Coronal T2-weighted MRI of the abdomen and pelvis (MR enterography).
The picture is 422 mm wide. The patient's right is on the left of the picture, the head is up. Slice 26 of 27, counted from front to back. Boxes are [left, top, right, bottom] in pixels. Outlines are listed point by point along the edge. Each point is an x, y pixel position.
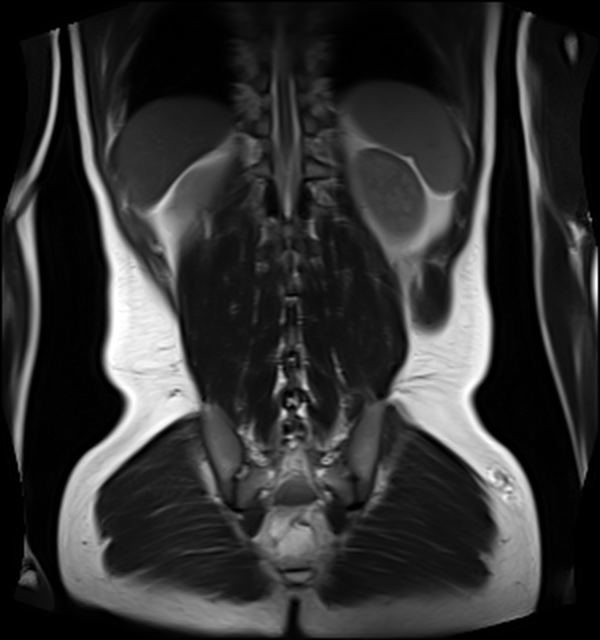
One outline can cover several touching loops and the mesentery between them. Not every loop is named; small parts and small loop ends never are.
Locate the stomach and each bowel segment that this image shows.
The slice passes through the rectum.
The rectum lies at box [268, 516, 315, 561].